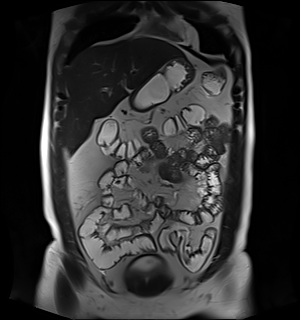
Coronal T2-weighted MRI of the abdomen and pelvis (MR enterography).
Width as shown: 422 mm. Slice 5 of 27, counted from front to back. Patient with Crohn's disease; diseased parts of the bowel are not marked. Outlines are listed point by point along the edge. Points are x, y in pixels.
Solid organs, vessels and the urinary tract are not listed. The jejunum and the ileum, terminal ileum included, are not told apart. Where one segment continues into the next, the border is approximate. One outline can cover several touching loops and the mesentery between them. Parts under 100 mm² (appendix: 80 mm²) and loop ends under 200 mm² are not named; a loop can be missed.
The slice passes through the stomach, the small bowel on both sides of the midline, the transverse colon on both sides of the midline and the sigmoid colon.
The stomach lies at outline 177,57 185,57 191,63 195,70 193,79 180,91 174,92 165,102 147,111 139,112 132,109 129,104 129,97 131,93 144,83 154,73 160,71 172,59.
Small bowel: outline 211,115 215,116 220,123 226,123 230,129 228,139 225,144 226,150 218,160 221,165 219,178 221,181 223,198 222,211 214,218 212,222 203,222 197,225 187,225 179,220 166,219 152,235 156,245 156,251 144,252 136,255 126,255 114,266 108,269 101,270 97,268 86,254 80,242 77,231 84,218 101,203 101,190 97,185 99,177 104,171 111,168 117,161 129,160 139,151 142,146 148,146 148,144 141,136 140,131 142,128 147,126 154,127 158,133 158,139 166,147 170,147 176,151 186,144 186,130 190,127 203,128 205,120, excluding the area inside outline 155,159 165,160 157,166 158,174 163,180 176,184 180,183 186,175 195,180 195,191 201,199 196,209 172,209 165,202 162,195 152,195 149,198 140,189 135,188 132,192 132,196 137,201 139,207 150,217 143,219 138,223 126,225 112,221 127,220 132,216 129,203 123,202 119,205 115,205 113,189 122,189 126,185 131,186 133,178 128,173 129,168 132,167 142,173 146,173 149,171 148,164 and outline 100,233 103,235 103,237 104,238 104,239 102,237 101,237 100,236.
The transverse colon appears in 3 parts: outline 109,118 117,121 119,128 118,136 122,141 125,142 134,139 138,139 140,141 140,148 131,158 117,159 110,155 105,155 96,143 96,134 101,123; outline 192,103 199,104 205,109 206,115 202,123 199,126 190,126 184,131 178,132 173,135 165,135 162,131 164,121 169,117 178,114 182,108; outline 221,67 225,70 226,82 219,94 207,96 201,86 201,75 205,71 214,71.
The sigmoid colon is seen at outline 175,221 184,223 190,229 189,243 193,251 199,247 201,237 206,228 214,227 216,229 216,237 213,248 203,266 196,272 188,271 181,264 175,252 163,252 159,247 157,241 159,232 162,228 168,226, excluding the area inside outline 173,234 177,235 180,241 179,244 177,245 173,244 170,238 171,235.